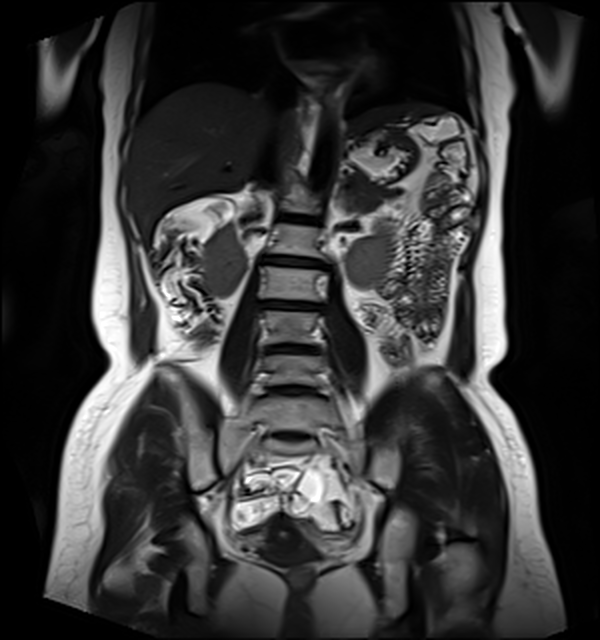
Magnetic resonance enterography at 3 T, coronal T2 HASTE.
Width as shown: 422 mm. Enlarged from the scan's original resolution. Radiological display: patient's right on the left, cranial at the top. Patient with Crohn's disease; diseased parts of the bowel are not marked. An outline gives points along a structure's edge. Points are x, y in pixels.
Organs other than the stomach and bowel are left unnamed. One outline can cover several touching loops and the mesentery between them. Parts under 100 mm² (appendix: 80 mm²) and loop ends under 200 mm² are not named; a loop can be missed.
This slice shows the stomach to the left of the midline, the small intestine on both sides of the midline, the cecum to the right of the midline, the ascending colon to the right of the midline, the transverse colon to the left of the midline, the descending colon to the left of the midline and the sigmoid colon to the left of the midline.
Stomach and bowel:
- Stomach: outline 380,126 405,130 419,150 415,167 399,181 385,185 370,181 346,159 346,150 356,140 368,130
- Small intestine: outline 258,460 283,462 300,470 319,472 325,484 321,499 301,515 274,511 257,525 236,527 232,521 232,486 240,479 242,466; outline 432,170 443,170 459,190 461,199 448,203 433,218 431,229 441,234 459,226 474,211 474,202 475,213 469,227 463,228 467,243 453,258 441,333 435,338 435,349 429,355 422,355 422,344 415,331 404,333 397,339 368,333 356,321 356,308 360,302 384,303 374,291 374,284 386,269 392,247 392,238 382,227 382,220 396,208 417,212 422,184
- Cecum: outline 206,306 221,306 225,325 221,335 213,343 196,347 184,339 176,326 199,314
- Ascending colon: outline 204,198 235,202 235,215 197,250 203,291 215,305 206,305 199,313 174,327 172,312 150,275 148,258 152,240 158,224 168,212
- Transverse colon: outline 440,116 457,118 463,126 463,135 449,143 430,145 418,135 418,126
- Descending colon: outline 398,338 407,338 411,342 411,359 401,369 390,369 380,359 378,344; outline 460,138 467,142 469,148 471,171 467,183 473,192 473,211 459,225 436,233 432,229 434,218 448,204 461,200 462,196 448,174 443,169 432,169 432,166 440,159 438,146
- Sigmoid colon: outline 332,500 341,500 351,510 355,520 351,529 344,531 336,525 334,512 330,507